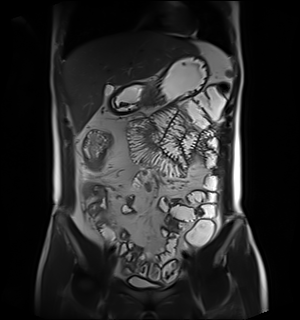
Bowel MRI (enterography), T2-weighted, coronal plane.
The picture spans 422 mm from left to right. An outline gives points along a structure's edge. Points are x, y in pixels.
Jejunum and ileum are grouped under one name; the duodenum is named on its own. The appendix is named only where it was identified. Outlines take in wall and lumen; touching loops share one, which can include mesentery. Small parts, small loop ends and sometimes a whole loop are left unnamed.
The stomach appears in 2 parts: outline (136, 82) (145, 84) (143, 87) (144, 95) (139, 108) (122, 115) (113, 113) (108, 105) (108, 100) (111, 94) (120, 87); outline (186, 55) (201, 56) (206, 61) (209, 68) (209, 76) (205, 84) (201, 90) (191, 96) (177, 100) (168, 105) (160, 106) (160, 92) (156, 88) (158, 82) (157, 80) (173, 61).
The jejunum/ileum lies in 2 separate regions: outline (172, 103) (177, 104) (182, 109) (187, 123) (199, 131) (208, 128) (212, 123) (216, 123) (219, 126) (217, 136) (219, 139) (219, 152) (217, 168) (215, 171) (218, 176) (218, 199) (215, 216) (200, 217) (194, 222) (188, 222) (184, 229) (179, 232) (175, 254) (160, 268) (160, 279) (154, 281) (135, 273) (124, 274) (122, 272) (122, 258) (115, 251) (115, 247) (102, 237) (95, 226) (95, 222) (86, 212) (86, 209) (95, 198) (95, 184) (97, 183) (103, 185) (107, 191) (107, 208) (103, 213) (103, 216) (113, 228) (116, 238) (121, 240) (119, 234) (122, 229) (125, 229) (129, 233) (129, 240) (142, 247) (143, 252) (148, 259) (164, 250) (166, 238) (161, 234) (160, 228) (166, 225) (164, 219) (167, 214) (157, 207) (159, 198) (162, 196) (165, 196) (169, 199) (180, 198) (183, 200) (183, 203) (186, 204) (185, 196) (192, 190) (202, 189) (204, 177) (211, 171) (205, 167) (202, 157) (195, 154) (184, 178) (167, 180) (156, 174) (154, 181) (149, 184) (134, 187) (132, 185) (132, 179) (141, 167) (135, 164) (130, 158) (125, 130) (127, 123) (130, 120) (143, 116) (147, 117) (155, 111) (162, 109); outline (131, 194) (134, 195) (132, 207) (135, 210) (135, 212) (123, 214) (120, 209) (121, 206) (126, 202) (126, 197).
The cecum is seen at outline (85, 182) (91, 182) (94, 185) (93, 193) (88, 199) (84, 198) (82, 192) (82, 185).
Ascending colon: outline (90, 129) (96, 129) (98, 131) (106, 148) (102, 162) (97, 168) (91, 168) (85, 163) (81, 148) (83, 139).
Transverse colon, 2 separate parts: outline (98, 130) (109, 133) (112, 136) (112, 142) (107, 148); outline (221, 81) (228, 82) (230, 84) (230, 89) (220, 119) (212, 122) (208, 127) (201, 130) (191, 126) (181, 107) (182, 103) (185, 99) (202, 91) (209, 84).
The sigmoid colon lies in 2 separate regions: outline (171, 258) (176, 258) (179, 261) (180, 271) (173, 281) (166, 283) (161, 279) (161, 268); outline (200, 218) (212, 218) (216, 224) (215, 232) (211, 238) (201, 246) (195, 247) (188, 245) (184, 240) (184, 234).